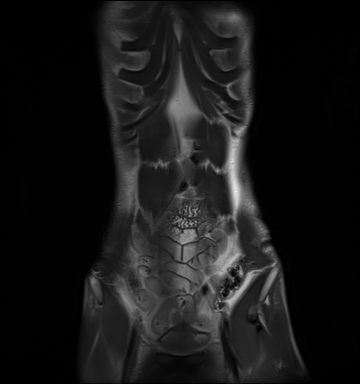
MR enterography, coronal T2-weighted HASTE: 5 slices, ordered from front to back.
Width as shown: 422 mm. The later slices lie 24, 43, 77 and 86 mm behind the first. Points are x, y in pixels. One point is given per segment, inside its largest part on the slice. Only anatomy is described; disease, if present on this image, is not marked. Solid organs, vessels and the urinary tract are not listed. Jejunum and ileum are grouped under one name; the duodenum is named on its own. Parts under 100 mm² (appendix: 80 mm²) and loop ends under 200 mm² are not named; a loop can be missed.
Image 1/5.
Small bowel (183, 240), transverse colon (173, 183), sigmoid colon (224, 288).
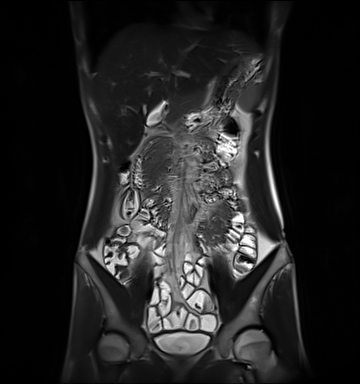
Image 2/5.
Stomach (251, 67), duodenum (154, 115), small bowel (159, 250), cecum (115, 262), ascending colon (120, 236), transverse colon (227, 146), descending colon (247, 255), sigmoid colon (201, 301).
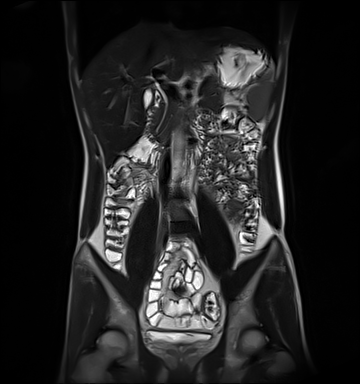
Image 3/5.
Stomach (238, 65), duodenum (147, 151), small bowel (244, 187), cecum (115, 257), ascending colon (116, 214), transverse colon (229, 116), descending colon (247, 237), sigmoid colon (208, 304).
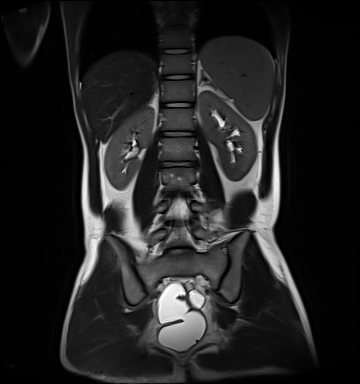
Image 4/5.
Sigmoid colon (196, 299), rectum (182, 327).
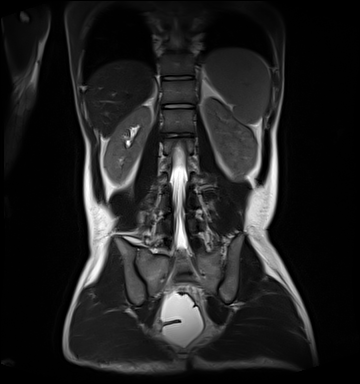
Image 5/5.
Rectum (183, 322).
Summary: stomach (images 2 and 3); duodenum (images 2 and 3); small bowel (images 1, 2 and 3); cecum (images 2 and 3); ascending colon (images 2 and 3); transverse colon (images 1, 2 and 3); descending colon (images 2 and 3); sigmoid colon (images 1, 2, 3 and 4); rectum (images 4 and 5).